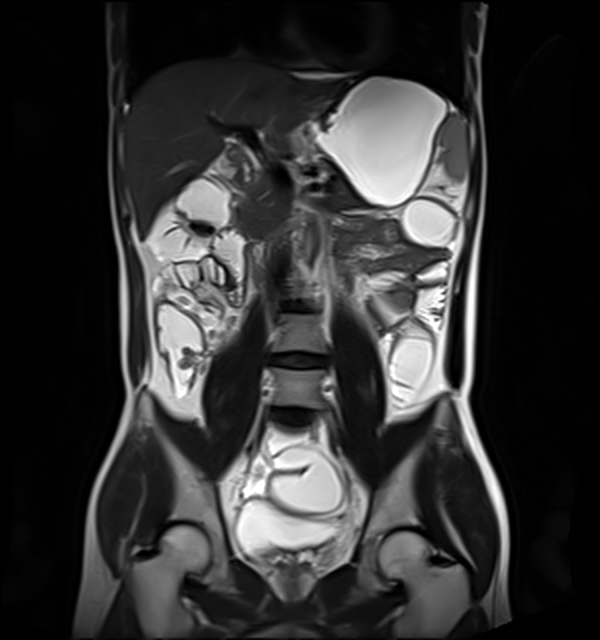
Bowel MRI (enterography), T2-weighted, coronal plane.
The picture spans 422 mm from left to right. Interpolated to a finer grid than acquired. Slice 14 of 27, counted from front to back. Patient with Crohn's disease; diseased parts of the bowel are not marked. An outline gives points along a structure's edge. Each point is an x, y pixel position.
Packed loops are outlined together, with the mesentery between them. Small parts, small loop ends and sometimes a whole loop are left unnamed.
The stomach appears in 2 parts: outline 220,152 227,152 230,158 241,162 241,187 236,187 231,181 212,171; outline 366,74 415,78 435,88 449,102 449,115 437,132 433,163 421,189 393,209 370,207 360,201 344,176 304,133 308,120 325,112 352,82.
The duodenum lies in 2 separate regions: outline 234,146 239,146 247,154 247,157 251,162 251,169 253,171 251,172 251,179 247,183 244,183 244,168 242,167 242,162 238,161 235,157 230,157 228,155 228,152; outline 294,228 305,230 299,249 296,249 291,243 283,249 274,249 269,254 263,269 260,269 250,259 248,248 254,242 260,240 277,242 284,234 289,234.
Small intestine, 4 separate parts: outline 226,226 235,226 249,240 245,250 247,293 241,307 225,306 221,333 206,341 206,332 196,315 196,296 183,287 168,287 156,293 150,282 172,264 197,262 207,256 210,238; outline 184,352 189,352 192,356 201,356 205,352 207,355 203,360 203,367 197,371 182,369 180,360; outline 258,454 267,456 271,462 271,471 265,478 265,491 263,495 244,499 240,495 240,488 246,479 250,462; outline 342,212 397,218 406,240 424,248 443,248 449,254 445,313 443,325 437,333 413,317 404,317 395,326 395,337 389,349 384,349 364,307 364,300 376,291 382,280 350,271 349,295 340,299 330,291 330,286 336,281 332,265 334,236 324,222 327,220 330,226 341,228 344,225.
The cecum lies at outline 176,364 186,372 195,372 193,387 183,397 176,397 172,393 170,380 166,375 166,368.
The ascending colon lies in 2 separate regions: outline 178,288 191,292 197,300 195,315 205,332 205,351 201,355 184,351 179,363 166,367 156,349 152,304 166,290; outline 204,172 211,172 231,190 229,221 209,237 192,233 174,207 178,192.
Transverse colon: outline 172,200 185,227 196,236 209,238 207,255 197,261 158,263 146,245 156,214.
The descending colon lies in 3 separate regions: outline 406,320 417,320 433,332 435,359 413,405 398,409 390,393 388,352; outline 414,196 439,198 455,210 457,231 449,245 418,245 406,237 400,225 400,210; outline 436,166 445,168 445,175 459,190 457,195 448,197 443,191 436,191 430,187.
The sigmoid colon is seen at outline 306,428 311,430 311,441 333,460 335,469 341,474 345,501 339,509 327,515 292,517 264,499 266,478 274,469 268,457 268,438 274,432 297,438 304,435.